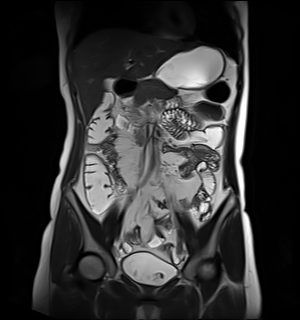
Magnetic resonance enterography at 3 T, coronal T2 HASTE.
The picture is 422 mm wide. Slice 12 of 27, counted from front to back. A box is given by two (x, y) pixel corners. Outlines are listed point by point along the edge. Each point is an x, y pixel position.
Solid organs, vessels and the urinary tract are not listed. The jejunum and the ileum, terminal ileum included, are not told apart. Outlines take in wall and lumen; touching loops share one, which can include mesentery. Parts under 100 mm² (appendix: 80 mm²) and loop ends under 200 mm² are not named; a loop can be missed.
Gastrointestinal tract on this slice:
- Stomach: box (113, 78)-(136, 105); box (154, 44)-(225, 90)
- Duodenum: box (133, 129)-(144, 146)
- Small intestine: outline (112, 130) (115, 131) (117, 134) (117, 137) (114, 140) (113, 143) (114, 149) (118, 155) (116, 167) (118, 169) (119, 174) (126, 183) (126, 191) (124, 193) (119, 193) (117, 191) (113, 184) (113, 179) (109, 173) (108, 166) (96, 152) (99, 146) (110, 135); outline (136, 225) (140, 227) (139, 235) (142, 243) (138, 245) (133, 245) (132, 251) (129, 254) (121, 256) (119, 254) (119, 247) (124, 240) (124, 236) (126, 233) (131, 232); outline (168, 213) (170, 215) (171, 221) (170, 232) (168, 233) (162, 225) (159, 225) (159, 229) (165, 237) (165, 240) (158, 247) (149, 247) (145, 243) (148, 241) (149, 238) (151, 237) (152, 234) (155, 231) (154, 221) (156, 219) (161, 218); outline (176, 96) (181, 99) (180, 106) (190, 114) (194, 115) (202, 125) (201, 129) (186, 131) (181, 139) (173, 137) (164, 128) (157, 127) (163, 111) (163, 107) (160, 102); box (157, 200)-(166, 208); outline (164, 143) (169, 144) (176, 148) (189, 148) (193, 146) (201, 145) (212, 150) (215, 149) (219, 154) (219, 166) (218, 169) (213, 173) (215, 177) (216, 186) (214, 192) (211, 195) (210, 206) (206, 212) (193, 214) (185, 207) (181, 201) (182, 200) (185, 200) (187, 203) (191, 202) (192, 198) (197, 192) (201, 184) (201, 179) (196, 172) (194, 172) (193, 175) (190, 178) (182, 178) (180, 176) (178, 168) (187, 159) (174, 151) (168, 151) (164, 153) (162, 151) (162, 146)
- Cecum: outline (112, 200) (112, 202) (107, 210) (101, 215) (93, 213) (88, 204) (88, 203) (90, 203) (101, 207)
- Ascending colon: outline (88, 153) (95, 153) (102, 159) (107, 166) (111, 180) (113, 199) (101, 206) (88, 202) (85, 197) (83, 186) (83, 161) (84, 156); box (86, 92)-(115, 150)
- Transverse colon: box (114, 114)-(133, 129); outline (210, 124) (220, 124) (224, 129) (222, 142) (214, 149) (201, 144) (189, 147) (176, 147) (170, 143) (169, 138) (181, 140) (186, 133) (194, 130) (202, 130); box (193, 80)-(230, 121)
- Descending colon: outline (210, 207) (212, 208) (212, 213) (211, 214) (211, 215) (209, 216) (205, 220) (200, 221) (199, 220) (200, 215) (201, 214) (203, 214) (204, 213) (206, 214) (207, 212) (209, 210)
- Sigmoid colon: outline (163, 243) (173, 244) (176, 249) (177, 256) (179, 259) (178, 263) (175, 264) (172, 262) (168, 250) (166, 251) (161, 250) (160, 246) (162, 245)